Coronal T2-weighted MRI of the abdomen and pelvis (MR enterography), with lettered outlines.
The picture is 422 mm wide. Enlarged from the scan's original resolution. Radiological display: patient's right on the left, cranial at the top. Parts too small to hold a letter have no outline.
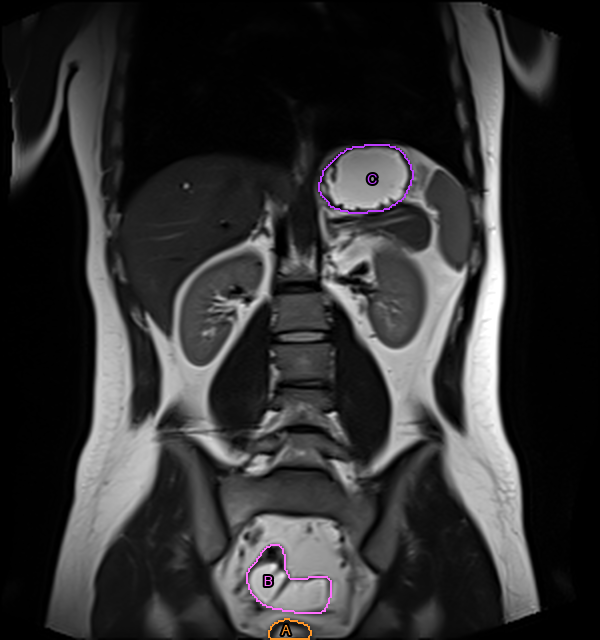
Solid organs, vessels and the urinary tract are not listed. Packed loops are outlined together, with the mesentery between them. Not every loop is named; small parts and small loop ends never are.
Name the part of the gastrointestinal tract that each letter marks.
A: rectum
B: sigmoid colon
C: stomach